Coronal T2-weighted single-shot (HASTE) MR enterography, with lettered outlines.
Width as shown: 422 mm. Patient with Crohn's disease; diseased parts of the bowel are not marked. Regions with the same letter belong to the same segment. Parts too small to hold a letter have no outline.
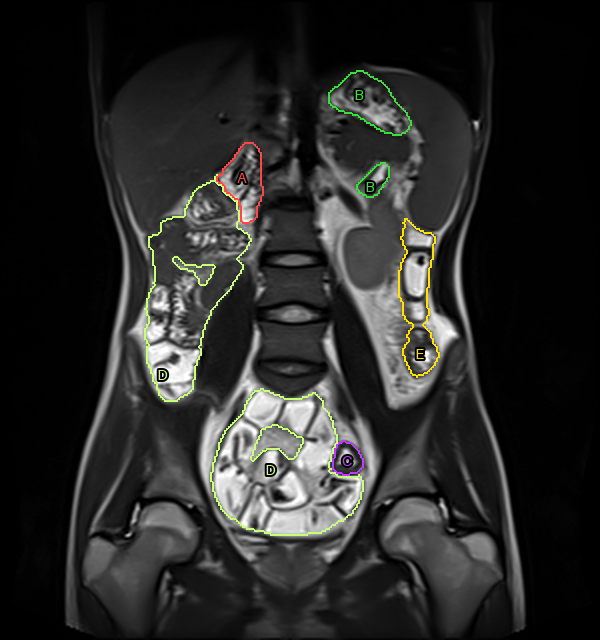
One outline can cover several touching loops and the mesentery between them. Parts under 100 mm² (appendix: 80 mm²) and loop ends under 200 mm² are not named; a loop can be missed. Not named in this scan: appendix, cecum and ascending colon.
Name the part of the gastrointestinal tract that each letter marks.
A: duodenum
B: stomach
C: sigmoid colon
D: small bowel
E: descending colon